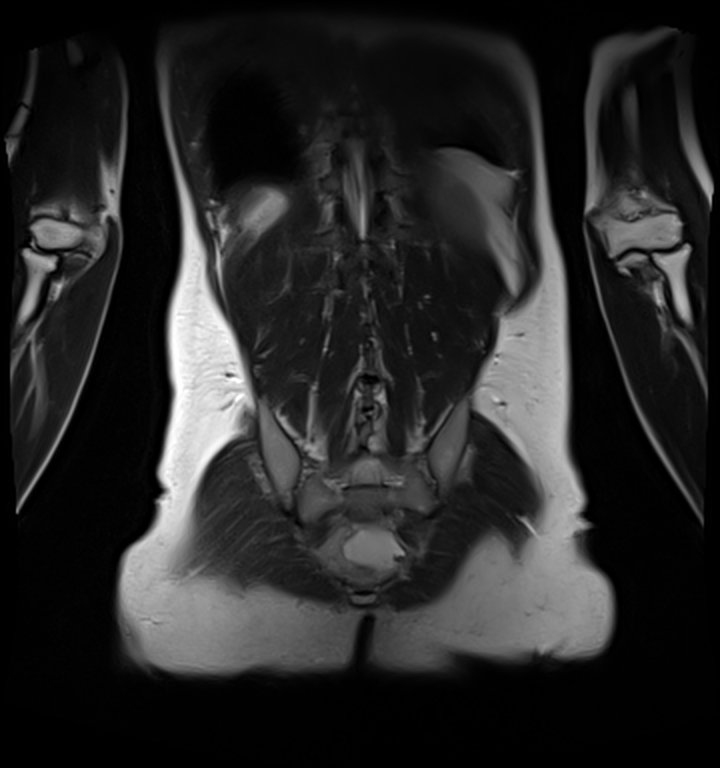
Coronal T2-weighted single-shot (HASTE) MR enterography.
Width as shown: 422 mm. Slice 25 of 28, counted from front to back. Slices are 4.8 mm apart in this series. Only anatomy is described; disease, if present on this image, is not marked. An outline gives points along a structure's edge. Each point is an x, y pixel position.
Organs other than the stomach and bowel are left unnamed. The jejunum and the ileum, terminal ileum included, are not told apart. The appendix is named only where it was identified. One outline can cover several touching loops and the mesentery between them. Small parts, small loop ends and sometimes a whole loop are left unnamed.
This slice shows the rectum.
The rectum is seen at outline (364, 524) (389, 526) (405, 546) (407, 555) (393, 581) (382, 581) (346, 561) (340, 549) (342, 542).